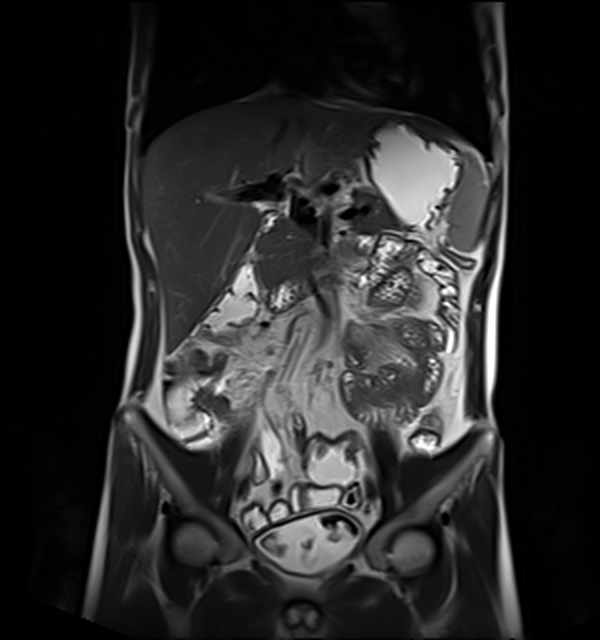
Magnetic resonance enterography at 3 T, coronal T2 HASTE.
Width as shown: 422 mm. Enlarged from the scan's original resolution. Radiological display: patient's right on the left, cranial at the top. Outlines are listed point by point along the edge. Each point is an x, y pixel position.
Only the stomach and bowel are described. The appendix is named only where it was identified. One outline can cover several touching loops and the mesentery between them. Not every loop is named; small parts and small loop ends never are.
Seen on this image: the stomach to the left of the midline, the duodenum on both sides of the midline, the small intestine on both sides of the midline, the cecum to the right of the midline, the ascending colon to the right of the midline, the transverse colon to the left of the midline, the descending colon to the left of the midline and the sigmoid colon to the left of the midline.
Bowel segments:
- Stomach: outline (388, 118) (403, 120) (426, 138) (447, 142) (461, 152) (463, 173) (459, 185) (449, 194) (441, 219) (429, 231) (402, 229) (366, 175) (364, 154) (368, 136) (372, 128)
- Duodenum: outline (268, 208) (279, 210) (283, 217) (269, 235) (258, 239) (256, 228) (260, 214); outline (300, 274) (309, 276) (311, 288) (303, 299) (285, 311) (270, 309) (264, 303) (264, 288); outline (356, 232) (377, 234) (377, 243) (375, 244) (371, 255) (367, 258) (367, 269) (365, 271) (360, 271) (355, 267) (342, 267) (339, 270) (339, 273) (335, 276) (335, 279) (332, 279) (329, 283) (316, 285) (316, 280) (312, 277) (312, 272) (317, 272) (318, 270) (329, 266) (330, 262) (342, 253) (346, 244) (350, 241) (347, 237) (342, 238) (344, 236) (353, 236)
- Small intestine: outline (188, 342) (193, 342) (196, 348) (210, 356) (216, 352) (225, 352) (229, 356) (221, 381) (231, 411) (223, 421) (213, 420) (215, 441) (205, 449) (188, 449) (171, 429) (164, 427) (164, 394) (182, 367) (176, 350); outline (294, 412) (303, 416) (308, 436) (321, 432) (335, 438) (346, 430) (355, 430) (365, 444) (365, 477) (343, 490) (335, 509) (304, 511) (272, 523) (261, 531) (250, 531) (240, 519) (242, 510) (250, 502) (267, 508) (274, 500) (285, 498) (292, 484) (308, 481) (292, 431); outline (264, 426) (271, 426) (279, 434) (283, 444) (285, 467) (279, 474) (279, 493) (272, 491) (271, 479) (266, 479) (259, 485) (252, 485) (248, 481) (252, 469) (252, 450); outline (404, 316) (433, 320) (443, 326) (445, 351) (439, 354) (443, 362) (441, 385) (413, 423) (400, 427) (384, 421) (377, 427) (368, 427) (352, 419) (340, 399) (338, 378) (346, 369) (342, 338) (344, 334) (349, 336) (351, 343) (361, 352) (361, 371) (373, 374) (388, 360) (393, 362) (402, 357) (404, 346) (394, 335) (394, 318); outline (382, 232) (393, 232) (419, 242) (411, 262) (413, 281) (421, 294) (415, 307) (402, 305) (389, 311) (370, 307) (366, 303) (368, 288) (342, 275) (348, 268) (355, 268) (358, 272) (368, 269) (368, 258) (378, 243) (378, 234)
- Cecum: outline (170, 356) (177, 360) (177, 371) (173, 374) (175, 377) (165, 388) (162, 409) (162, 380) (164, 376) (168, 375) (164, 371) (164, 364)
- Ascending colon: outline (248, 260) (255, 262) (261, 280) (261, 301) (255, 321) (235, 345) (210, 341) (205, 337) (192, 339) (190, 332) (216, 305) (238, 268)
- Transverse colon: outline (420, 246) (427, 246) (440, 260) (451, 266) (461, 280) (459, 345) (453, 353) (444, 347) (444, 326) (434, 317) (434, 312) (438, 309) (438, 284) (433, 277) (416, 267) (416, 252)
- Descending colon: outline (440, 236) (445, 238) (443, 241) (448, 248) (460, 256) (473, 258) (475, 265) (471, 269) (456, 269) (451, 263) (440, 257) (436, 245)
- Sigmoid colon: outline (358, 482) (363, 490) (361, 507) (355, 511) (340, 507) (338, 502) (344, 495) (344, 490); outline (434, 408) (439, 410) (443, 420) (441, 443) (433, 453) (414, 451) (408, 445) (408, 436) (418, 427) (420, 418)